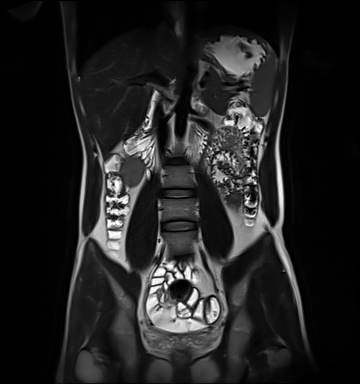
Bowel MRI (enterography), T2-weighted, coronal plane.
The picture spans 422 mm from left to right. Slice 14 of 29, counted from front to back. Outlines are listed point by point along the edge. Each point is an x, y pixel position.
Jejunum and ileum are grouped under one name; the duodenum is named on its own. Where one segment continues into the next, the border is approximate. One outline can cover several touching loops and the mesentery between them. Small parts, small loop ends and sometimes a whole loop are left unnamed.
The slice passes through the stomach to the left of the midline, the duodenum to the right of the midline, the small intestine on both sides of the midline, the ascending colon to the right of the midline, the transverse colon to the left of the midline, the descending colon to the left of the midline, the sigmoid colon and the rectum.
Bowel segments:
- Stomach: outline (221, 34) (255, 38) (265, 48) (265, 61) (249, 80) (232, 85) (227, 84) (222, 72) (202, 59) (203, 44) (206, 41) (216, 39)
- Duodenum: outline (153, 88) (161, 93) (161, 100) (153, 113) (151, 133) (154, 136) (155, 161) (153, 168) (149, 169) (139, 157) (127, 155) (122, 148) (122, 144) (141, 125) (147, 109) (150, 92)
- Small intestine: outline (163, 258) (187, 263) (197, 270) (198, 280) (196, 283) (185, 278) (172, 281) (166, 289) (166, 299) (172, 304) (183, 303) (189, 309) (192, 319) (205, 323) (209, 327) (195, 331) (165, 331) (151, 322) (145, 312) (145, 299) (152, 272); outline (223, 126) (234, 128) (239, 133) (248, 155) (255, 163) (254, 168) (250, 171) (242, 184) (242, 211) (235, 211) (228, 206) (223, 196) (213, 183) (203, 155) (198, 150) (198, 137) (200, 135) (200, 132) (197, 130) (198, 127) (211, 132)
- Ascending colon: outline (114, 153) (117, 153) (121, 158) (118, 174) (129, 195) (127, 204) (129, 209) (124, 217) (121, 229) (122, 235) (118, 240) (119, 248) (117, 250) (112, 250) (107, 244) (104, 212) (105, 175) (103, 164)
- Transverse colon: outline (233, 103) (244, 105) (249, 108) (250, 111) (248, 110) (244, 115) (237, 116) (234, 126) (227, 126) (223, 123) (223, 118) (226, 115) (229, 106)
- Descending colon: outline (248, 111) (251, 112) (255, 117) (263, 123) (263, 130) (257, 147) (256, 159) (255, 159) (252, 149) (248, 145) (247, 139) (241, 134) (236, 126) (237, 117) (244, 116); outline (257, 166) (259, 207) (255, 216) (254, 224) (252, 226) (247, 226) (244, 223) (245, 216) (243, 213) (243, 184) (251, 171)
- Sigmoid colon: outline (191, 283) (198, 289) (201, 297) (205, 298) (209, 295) (214, 295) (218, 298) (221, 312) (214, 323) (208, 324) (193, 318) (190, 309) (181, 301) (190, 288)
- Rectum: outline (179, 279) (189, 281) (190, 286) (180, 301) (172, 303) (169, 301) (168, 289) (174, 281); outline (174, 353) (186, 355) (187, 359) (183, 362) (179, 362) (173, 358) (172, 355)